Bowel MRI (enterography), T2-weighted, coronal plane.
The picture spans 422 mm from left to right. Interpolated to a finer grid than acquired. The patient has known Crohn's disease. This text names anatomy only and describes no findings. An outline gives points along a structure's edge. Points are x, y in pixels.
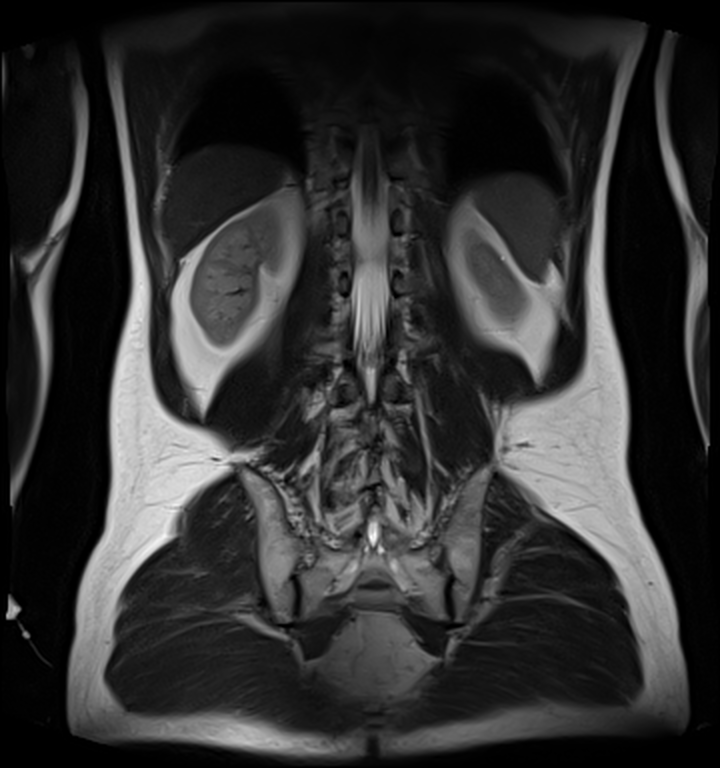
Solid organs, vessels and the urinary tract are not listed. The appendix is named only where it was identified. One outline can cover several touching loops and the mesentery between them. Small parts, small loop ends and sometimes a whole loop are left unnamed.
No stomach, small bowel, colon or rectum is identified on this slice.